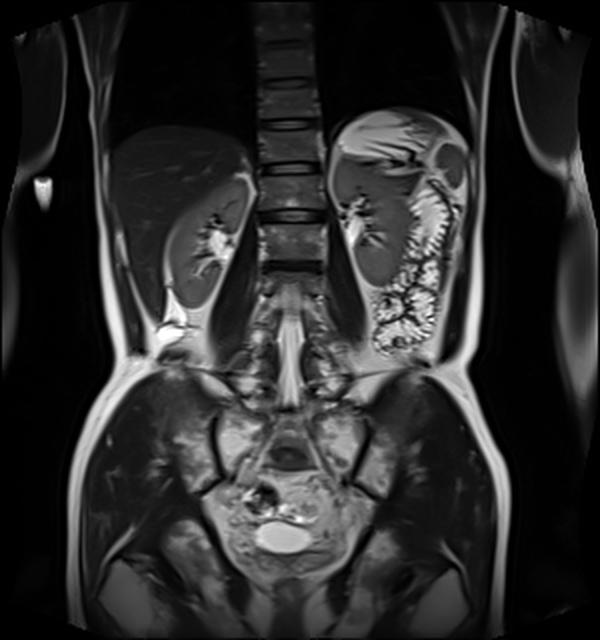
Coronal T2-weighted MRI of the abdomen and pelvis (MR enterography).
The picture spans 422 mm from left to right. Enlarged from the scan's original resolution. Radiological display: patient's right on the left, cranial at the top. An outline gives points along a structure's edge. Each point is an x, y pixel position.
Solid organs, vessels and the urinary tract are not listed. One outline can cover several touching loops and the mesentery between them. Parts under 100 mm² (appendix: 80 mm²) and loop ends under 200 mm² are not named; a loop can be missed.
Stomach and bowel:
- Stomach: outline 380,108 397,110 429,126 435,132 431,151 423,159 407,165 344,155 336,147 340,128 356,116
- Small intestine: outline 250,486 257,488 259,501 268,506 279,506 282,502 301,506 309,514 305,523 288,525 266,521 254,515 240,501 240,494; outline 424,188 437,190 449,210 449,231 439,248 439,287 443,291 439,294 435,331 431,339 413,349 396,349 384,355 372,341 376,329 372,300 392,281 402,265 406,238 412,229 408,206
- Ascending colon: outline 166,270 173,276 173,291 177,299 187,308 189,314 185,335 177,343 162,343 156,335 156,328 166,307
- Descending colon: outline 432,178 439,180 439,183 447,188 459,206 459,215 455,220 453,245 449,252 451,255 447,264 447,279 443,289 440,287 440,248 450,231 450,210 444,196 437,189 428,185 428,180
- Sigmoid colon: outline 264,484 269,484 277,490 279,505 268,505 262,501 260,486
- Rectum: outline 282,578 295,578 301,582 303,591 295,603 284,603 276,597 274,584